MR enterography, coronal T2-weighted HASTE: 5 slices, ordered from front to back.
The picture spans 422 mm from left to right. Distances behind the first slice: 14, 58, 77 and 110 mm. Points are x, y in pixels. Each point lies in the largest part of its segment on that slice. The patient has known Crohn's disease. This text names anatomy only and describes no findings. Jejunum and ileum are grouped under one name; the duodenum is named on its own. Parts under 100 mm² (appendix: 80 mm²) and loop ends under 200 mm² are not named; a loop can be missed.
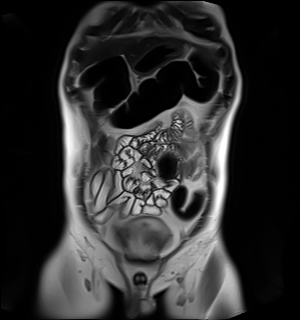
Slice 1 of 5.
Stomach (150, 63), small intestine (137, 207), ascending colon (89, 78), transverse colon (175, 81), sigmoid colon (178, 197).
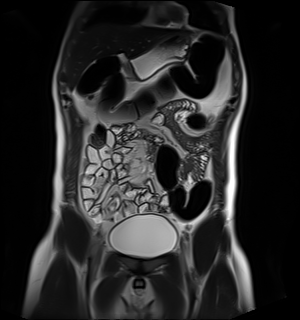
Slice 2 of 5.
Stomach (173, 50), small intestine (89, 170), ascending colon (90, 87), transverse colon (206, 57), sigmoid colon (165, 161).
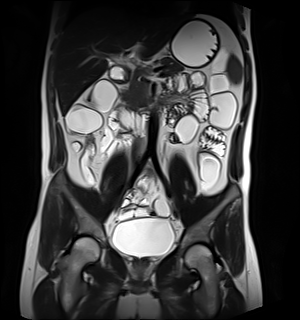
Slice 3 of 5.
Stomach (194, 45), duodenum (135, 122), small intestine (205, 106), cecum (76, 145), ascending colon (80, 120), descending colon (223, 111), sigmoid colon (209, 166).
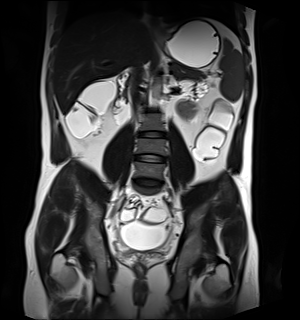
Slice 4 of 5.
Stomach (196, 44), duodenum (121, 111), small intestine (185, 89), ascending colon (85, 116), descending colon (208, 144), sigmoid colon (155, 215), rectum (141, 269).
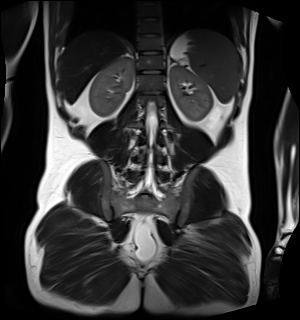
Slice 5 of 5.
Stomach (179, 53), descending colon (217, 115), rectum (145, 250).
In order along the tract: stomach on slices 1, 2, 3, 4 and 5; duodenum on slices 3 and 4; small intestine on slices 1, 2, 3 and 4; cecum on slice 3; ascending colon on slices 1, 2, 3 and 4; transverse colon on slices 1 and 2; descending colon on slices 3, 4 and 5; sigmoid colon on slices 1, 2, 3 and 4; rectum on slices 4 and 5.